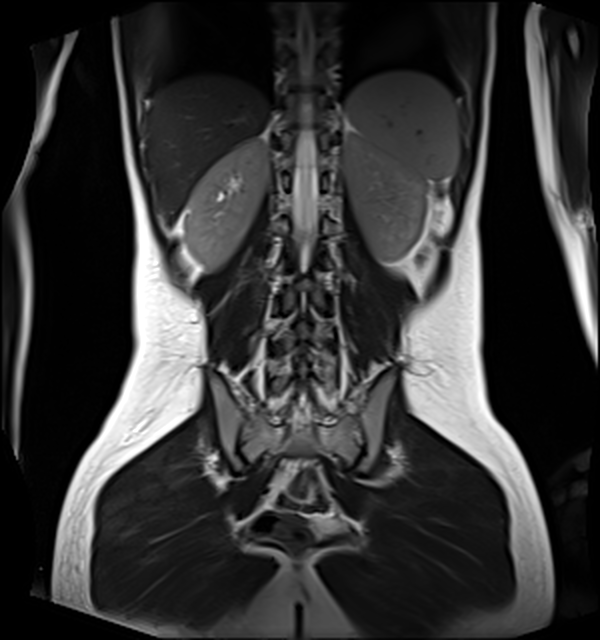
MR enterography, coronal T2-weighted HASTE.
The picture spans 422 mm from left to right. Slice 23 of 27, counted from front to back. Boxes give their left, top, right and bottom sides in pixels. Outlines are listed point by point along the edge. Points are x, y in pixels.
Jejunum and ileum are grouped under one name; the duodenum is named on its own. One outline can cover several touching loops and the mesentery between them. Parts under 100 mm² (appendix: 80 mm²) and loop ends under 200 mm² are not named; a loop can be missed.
Seen on this image: the descending colon on the patient's left, the sigmoid colon and the rectum.
The descending colon is seen at outline (432, 210) (439, 210) (441, 212) (439, 229) (435, 232) (437, 234) (437, 241) (431, 244) (431, 249) (427, 254) (427, 261) (419, 269) (416, 269) (414, 267) (416, 252) (420, 246) (423, 246) (428, 241) (426, 239) (426, 234) (432, 227) (432, 216) (430, 215).
The sigmoid colon is seen at box left=278, top=468, right=329, bottom=513.
The rectum occupies box left=250, top=510, right=313, bottom=557.